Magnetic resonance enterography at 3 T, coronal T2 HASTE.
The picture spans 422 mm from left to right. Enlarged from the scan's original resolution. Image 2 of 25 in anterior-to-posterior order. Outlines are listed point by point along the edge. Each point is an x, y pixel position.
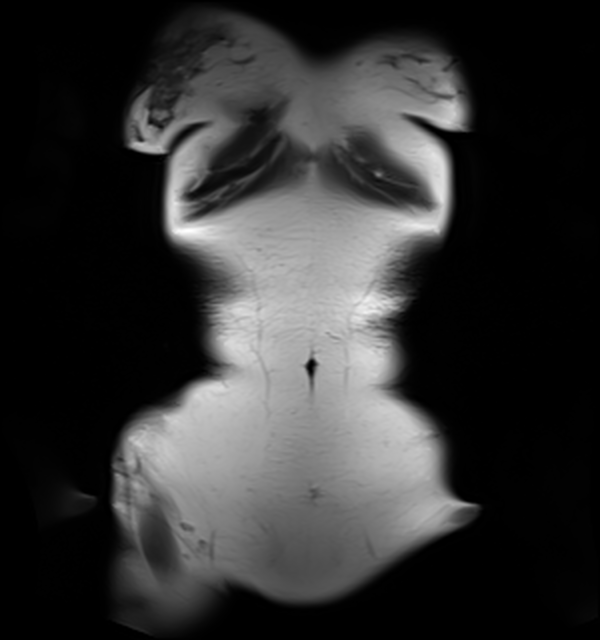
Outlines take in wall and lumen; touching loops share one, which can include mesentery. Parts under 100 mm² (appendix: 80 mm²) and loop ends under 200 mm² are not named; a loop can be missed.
None of the segments from stomach to rectum is seen here.